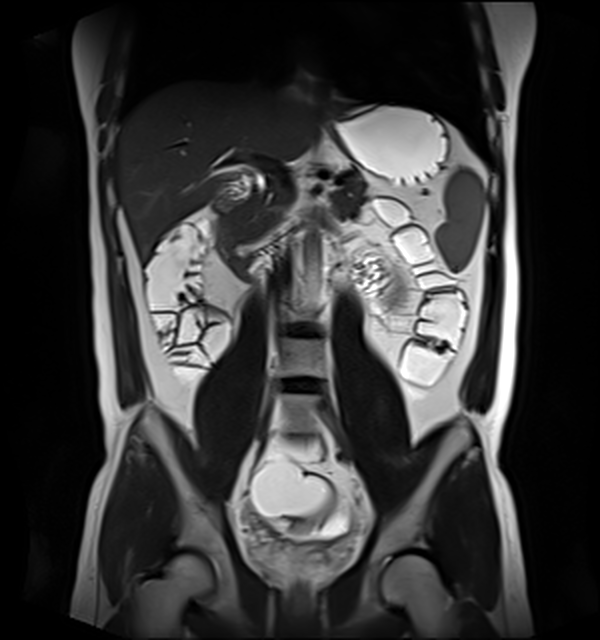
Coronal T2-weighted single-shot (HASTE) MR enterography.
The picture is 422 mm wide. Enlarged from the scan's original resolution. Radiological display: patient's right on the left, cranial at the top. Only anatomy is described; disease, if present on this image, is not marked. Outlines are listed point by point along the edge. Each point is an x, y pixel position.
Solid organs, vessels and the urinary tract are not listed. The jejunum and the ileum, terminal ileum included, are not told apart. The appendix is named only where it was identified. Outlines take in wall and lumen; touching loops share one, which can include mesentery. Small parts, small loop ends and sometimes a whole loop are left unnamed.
Stomach: outline 384,102 429,110 445,124 451,142 449,155 445,167 427,183 394,187 348,159 334,143 330,124 336,118 345,118.
The duodenum lies in 2 separate regions: outline 236,170 251,170 257,176 257,189 231,213 218,215 212,211 212,200 226,176; outline 276,236 285,236 287,247 275,267 255,285 242,283 222,263 216,251 218,242 227,242 233,244 240,254 247,254.
The small bowel appears in 2 parts: outline 196,274 203,274 201,291 197,295 210,306 223,306 231,316 231,333 211,369 174,365 166,355 166,350 174,345 178,335 178,312 187,312 196,305 196,298 191,293 184,295 188,276; outline 362,250 373,250 381,254 389,270 391,281 379,299 364,297 354,289 350,281 352,258 356,252.
The cecum is seen at outline 152,294 171,294 179,302 175,337 165,351 160,351 156,328 148,311 148,298.
The ascending colon occupies outline 180,220 194,224 209,220 209,231 205,236 207,245 203,248 203,259 199,260 201,269 187,272 179,295 152,293 147,299 142,299 148,293 148,260 154,257 164,234.
The transverse colon occupies outline 374,196 397,198 389,210 389,219 385,223 382,223 370,209 370,200.
The descending colon lies at outline 396,200 405,202 415,221 427,230 439,267 457,280 469,304 469,319 459,351 425,399 414,399 398,375 400,348 414,333 412,326 422,292 390,243 390,228 386,222.
The sigmoid colon appears in 2 parts: outline 276,452 307,470 295,484 295,513 299,519 264,517 248,497 248,480 252,472; outline 336,508 349,518 349,531 337,539 324,539 316,533 318,524 324,521 324,516 333,514.
The rectum is seen at outline 306,472 323,474 339,492 339,505 333,513 324,515 323,521 300,519 296,513 296,484.